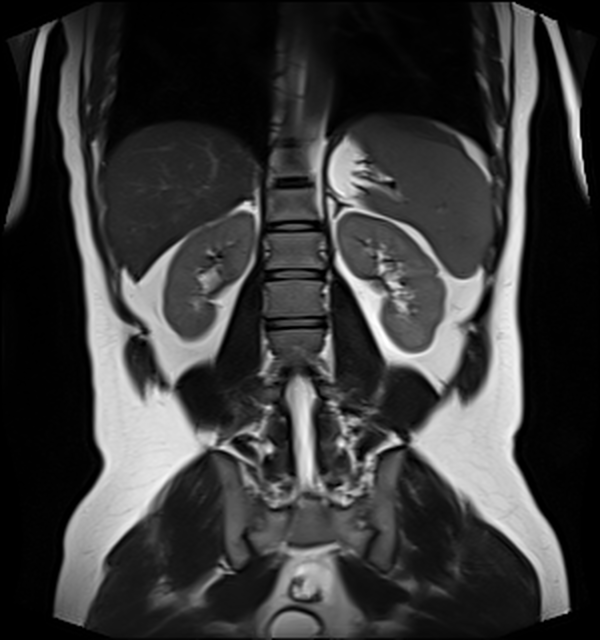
MR enterography, coronal T2-weighted HASTE.
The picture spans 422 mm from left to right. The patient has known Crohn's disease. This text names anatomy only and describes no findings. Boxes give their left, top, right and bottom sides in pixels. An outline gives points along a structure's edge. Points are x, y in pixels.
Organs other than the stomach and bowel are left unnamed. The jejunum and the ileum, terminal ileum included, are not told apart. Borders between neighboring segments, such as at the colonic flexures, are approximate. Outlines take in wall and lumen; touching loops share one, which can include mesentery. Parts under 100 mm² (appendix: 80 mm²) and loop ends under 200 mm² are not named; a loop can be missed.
Seen on this image: the stomach and the rectum.
Gastrointestinal tract on this slice:
- Stomach: box left=322, top=132, right=373, bottom=199
- Rectum: box left=266, top=606, right=325, bottom=639; box left=288, top=560, right=335, bottom=603